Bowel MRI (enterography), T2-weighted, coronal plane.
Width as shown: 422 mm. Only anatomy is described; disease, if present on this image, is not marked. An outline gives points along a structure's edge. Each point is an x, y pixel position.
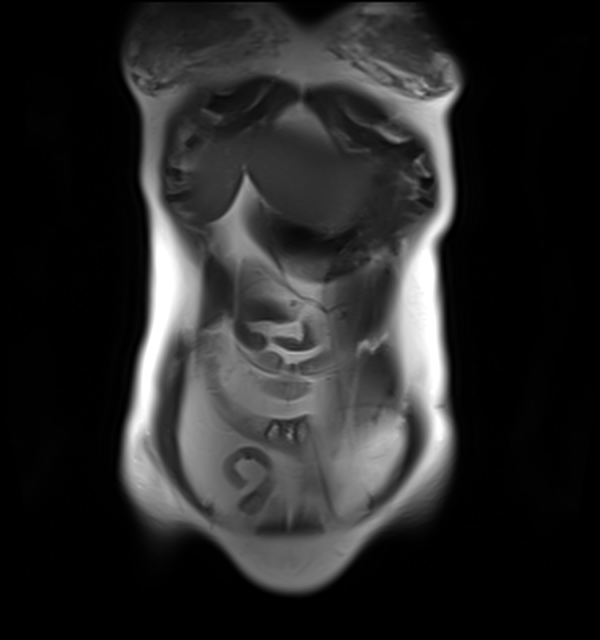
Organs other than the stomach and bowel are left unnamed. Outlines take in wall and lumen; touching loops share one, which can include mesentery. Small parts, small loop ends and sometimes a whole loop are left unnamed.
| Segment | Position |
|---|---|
| stomach | outline 258,208 276,218 311,228 324,238 339,236 352,228 365,232 374,226 381,226 385,235 361,267 331,279 302,277 280,263 250,231 248,216 |
| jejunum/ileum | outline 242,448 259,450 267,458 269,465 254,467 247,474 245,483 236,487 228,479 226,462 234,452; outline 238,324 245,324 250,330 261,332 267,338 267,345 262,352 277,352 286,366 315,360 317,371 311,375 302,375 289,369 282,369 277,373 262,371 254,365 254,360 262,352 252,351 242,345 234,331; outline 264,482 269,484 269,493 263,505 255,513 242,511 240,500; outline 258,304 273,304 285,312 289,319 283,323 269,319 254,321 248,314; outline 304,334 313,340 313,347 303,351 288,351 272,341 276,336 291,336 301,340; outline 280,382 301,384 303,391 293,399 280,397 274,391 276,384 |
| transverse colon | outline 208,362 215,366 215,385 228,406 242,414 268,422 305,418 307,433 291,451 276,449 240,433 220,415 204,389 204,366 |